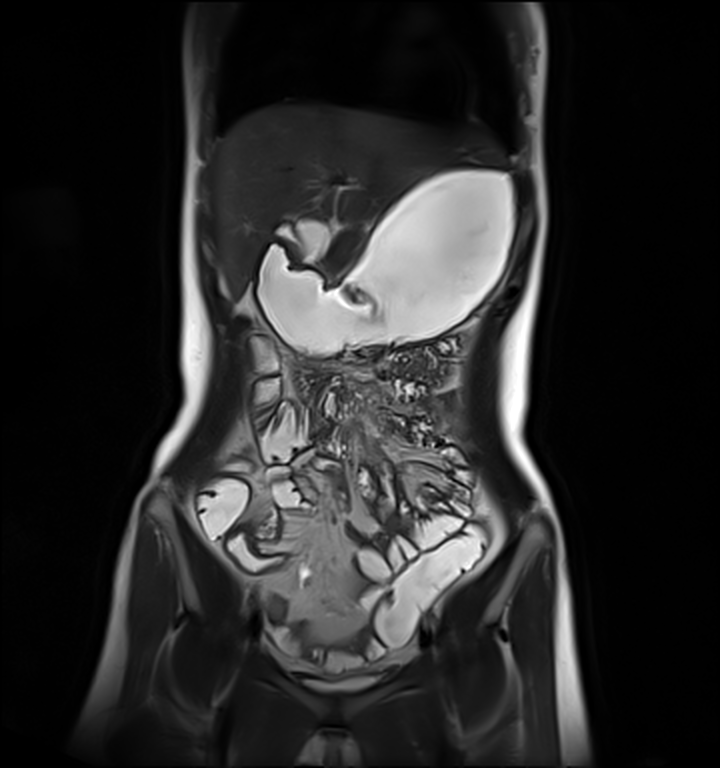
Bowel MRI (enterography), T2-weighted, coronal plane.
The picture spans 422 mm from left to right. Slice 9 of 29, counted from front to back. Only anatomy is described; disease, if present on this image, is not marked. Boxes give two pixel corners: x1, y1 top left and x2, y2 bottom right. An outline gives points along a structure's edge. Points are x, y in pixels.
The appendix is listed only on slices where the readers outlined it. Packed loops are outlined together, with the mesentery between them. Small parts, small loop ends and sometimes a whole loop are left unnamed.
Seen on this image: the stomach on both sides of the midline, the small intestine on both sides of the midline, the cecum to the right of the midline, the ascending colon to the right of the midline, the transverse colon on both sides of the midline and the sigmoid colon.
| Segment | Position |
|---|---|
| stomach | box x1=254 y1=166 x2=519 y2=363 |
| small intestine | outline 294,370 341,374 345,385 361,394 359,407 347,418 341,432 347,463 339,471 325,472 325,491 315,513 282,509 283,537 277,543 257,542 260,552 287,552 287,565 265,573 246,573 226,555 222,538 240,524 255,526 266,517 272,488 264,479 264,470 268,466 291,466 294,458 322,433 326,421 323,413 296,397; outline 270,592 277,592 289,604 290,620 305,618 305,633 314,642 331,646 358,628 371,626 385,646 385,659 345,675 316,675 290,661 268,641 256,615 258,604; outline 388,404 402,414 431,420 446,444 457,444 465,450 475,470 475,511 465,527 431,551 414,557 373,607 360,609 356,598 368,587 368,580 356,573 352,561 356,544 346,535 346,520 351,520 362,534 371,534 378,522 360,495 358,464 371,464 375,472 376,466 386,460 394,464 423,460 446,469 440,456 429,447 404,443 399,433 390,435 378,427 372,412; outline 456,334 463,338 461,349 457,353 439,355 459,356 461,361 448,361 443,373 430,369 427,363 412,363 401,372 429,382 427,395 398,401 378,383 380,372 372,367 376,352 427,348 434,342 443,342 444,338 455,338 |
| cecum | box x1=194 y1=474 x2=253 y2=541 |
| ascending colon | outline 248,444 253,446 253,451 247,457 255,460 257,469 249,475 222,475 218,468 |
| transverse colon | outline 236,314 253,318 277,344 283,356 281,383 285,384 285,393 323,416 319,435 293,458 291,465 266,467 254,447 246,407 250,370 244,340 234,329; outline 454,388 465,390 467,396 469,437 465,441 446,439 433,419 424,419 408,409 410,402 415,404 418,400 439,396 |
| sigmoid colon | outline 476,518 485,518 493,532 481,561 439,598 405,647 386,649 370,625 370,612 382,599 384,590 414,558 431,552 |